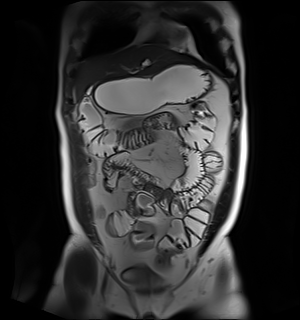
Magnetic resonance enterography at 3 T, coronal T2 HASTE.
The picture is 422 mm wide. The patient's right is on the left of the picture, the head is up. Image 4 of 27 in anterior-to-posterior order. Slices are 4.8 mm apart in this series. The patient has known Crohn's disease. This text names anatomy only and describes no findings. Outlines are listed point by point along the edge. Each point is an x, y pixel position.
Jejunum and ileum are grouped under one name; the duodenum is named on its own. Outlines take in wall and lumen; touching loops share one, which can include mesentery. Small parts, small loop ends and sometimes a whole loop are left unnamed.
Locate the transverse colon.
Outline 86,96 90,97 94,105 101,113 103,117 103,125 106,129 122,132 119,141 115,145 114,154 106,158 96,157 88,152 81,135 81,131 77,124 77,122 82,116 79,110 79,103; outline 199,100 204,101 208,108 214,114 216,117 216,125 213,137 210,140 205,139 198,143 195,142 190,144 180,137 174,130 180,126 184,126 193,118 189,106 191,103.
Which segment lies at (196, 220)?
Descending colon.
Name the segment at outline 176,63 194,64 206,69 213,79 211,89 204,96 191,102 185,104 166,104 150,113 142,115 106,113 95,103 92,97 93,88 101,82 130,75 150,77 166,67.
Stomach.
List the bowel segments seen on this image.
Seen on this image: the stomach on both sides of the midline, the small intestine on both sides of the midline, the transverse colon on both sides of the midline, the descending colon to the left of the midline and the sigmoid colon on both sides of the midline.